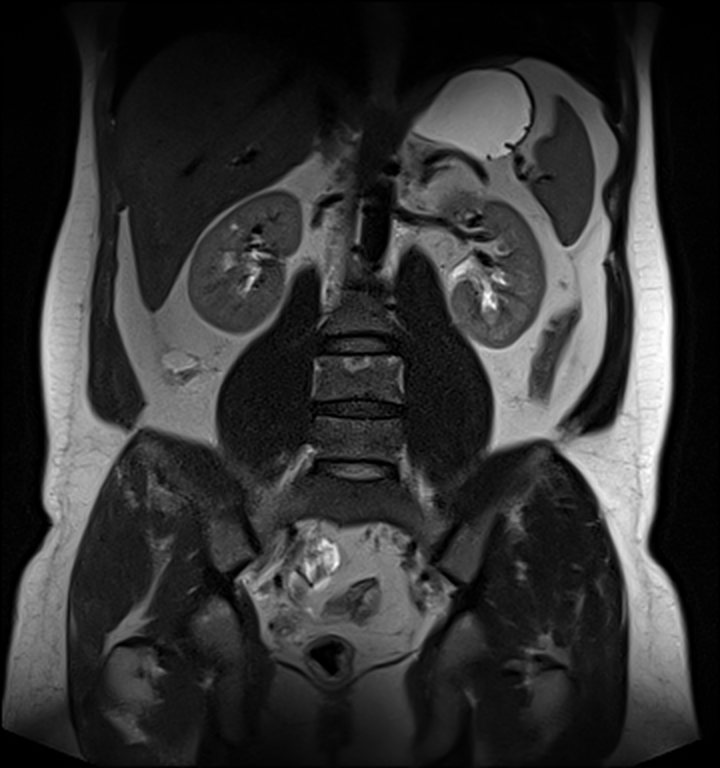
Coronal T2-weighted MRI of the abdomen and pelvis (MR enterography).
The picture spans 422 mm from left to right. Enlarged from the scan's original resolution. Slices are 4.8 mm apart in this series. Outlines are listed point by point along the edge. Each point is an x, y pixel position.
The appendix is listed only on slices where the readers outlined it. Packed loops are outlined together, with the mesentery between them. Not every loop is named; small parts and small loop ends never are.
Seen on this image: the stomach on the left side, the small intestine, the ascending colon on the right side, the descending colon on the left side, the sigmoid colon and the rectum.
The stomach is seen at outline 474,66 511,68 531,88 535,121 525,141 505,159 480,161 457,149 420,139 410,129 414,114 452,74.
Small intestine: outline 322,536 339,546 341,563 327,585 314,591 304,607 288,597 286,580 308,546.
The ascending colon occupies outline 170,346 191,350 207,367 185,385 168,383 160,356.
The descending colon lies at outline 574,304 579,306 579,317 555,370 551,395 543,403 532,401 526,395 526,388 528,368 536,346 552,320 569,312.
The sigmoid colon occupies outline 364,578 375,578 379,582 379,605 365,623 360,625 363,617 356,619 356,623 347,613 330,615 324,611 328,600 341,596 354,582.
The rectum occupies outline 326,634 341,636 355,648 353,671 337,685 322,681 304,661 306,646.